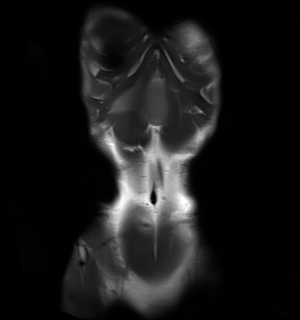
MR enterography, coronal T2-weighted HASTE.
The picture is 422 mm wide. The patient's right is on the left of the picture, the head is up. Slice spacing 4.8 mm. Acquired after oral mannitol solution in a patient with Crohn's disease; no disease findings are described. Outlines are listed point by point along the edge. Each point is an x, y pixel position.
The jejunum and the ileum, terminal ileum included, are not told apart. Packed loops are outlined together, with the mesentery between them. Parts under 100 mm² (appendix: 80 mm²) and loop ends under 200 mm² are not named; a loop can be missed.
No stomach, small bowel, colon or rectum is identified on this slice.